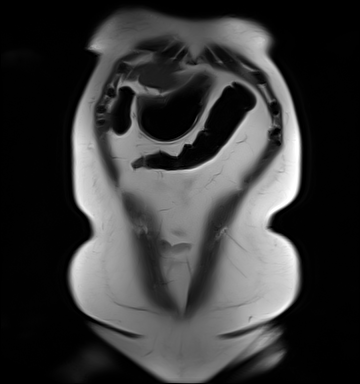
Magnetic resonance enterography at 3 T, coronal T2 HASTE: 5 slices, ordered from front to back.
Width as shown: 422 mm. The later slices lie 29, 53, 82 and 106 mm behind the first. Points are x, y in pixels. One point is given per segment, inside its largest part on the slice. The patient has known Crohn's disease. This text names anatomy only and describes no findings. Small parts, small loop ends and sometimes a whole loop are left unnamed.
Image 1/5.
Stomach (165, 118), small intestine (166, 247), transverse colon (226, 115).
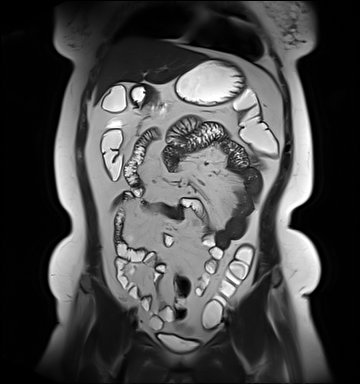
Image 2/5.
Stomach (210, 83), small intestine (187, 203), transverse colon (113, 137), descending colon (253, 131), sigmoid colon (236, 271).
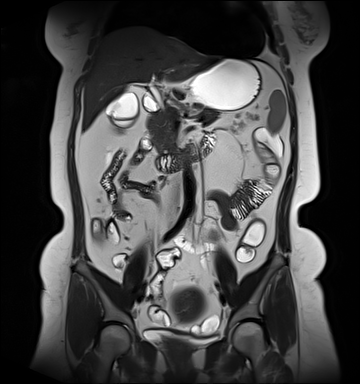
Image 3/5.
Stomach (232, 84), duodenum (166, 163), small intestine (265, 185), cecum (97, 224), ascending colon (121, 124), transverse colon (125, 106), descending colon (266, 144), sigmoid colon (210, 325).
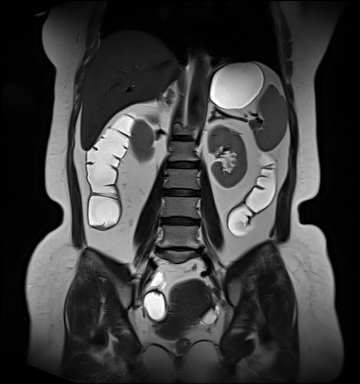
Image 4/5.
Stomach (234, 86), ascending colon (104, 206), descending colon (263, 192), sigmoid colon (154, 305), rectum (183, 344).
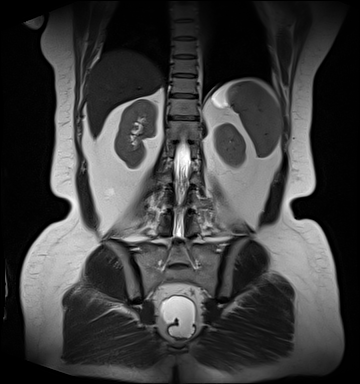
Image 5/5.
Stomach (219, 98), sigmoid colon (170, 308), rectum (183, 328).
In order along the tract: stomach (images 1, 2, 3, 4 and 5); duodenum (image 3); small intestine (images 1, 2 and 3); cecum (image 3); ascending colon (images 3 and 4); transverse colon (images 1, 2 and 3); descending colon (images 2, 3 and 4); sigmoid colon (images 2, 3, 4 and 5); rectum (images 4 and 5).